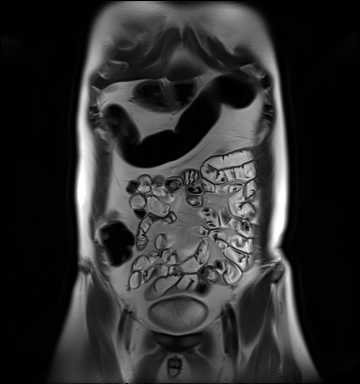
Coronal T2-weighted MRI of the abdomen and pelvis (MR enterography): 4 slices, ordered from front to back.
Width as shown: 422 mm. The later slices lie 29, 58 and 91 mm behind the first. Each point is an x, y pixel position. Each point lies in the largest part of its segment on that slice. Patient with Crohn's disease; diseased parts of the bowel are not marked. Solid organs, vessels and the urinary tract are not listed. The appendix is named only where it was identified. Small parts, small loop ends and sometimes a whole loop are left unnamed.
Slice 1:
Stomach (154, 95), jejunum/ileum (246, 248), cecum (118, 242), transverse colon (156, 149).
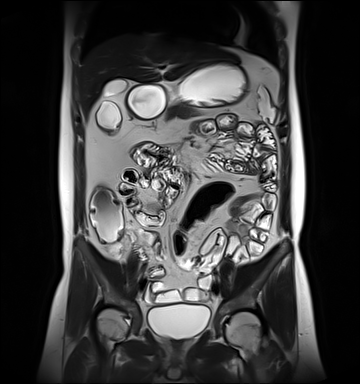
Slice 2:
Stomach (221, 84), jejunum/ileum (188, 264), cecum (107, 237), ascending colon (105, 210), transverse colon (108, 117), descending colon (270, 113), sigmoid colon (209, 197).
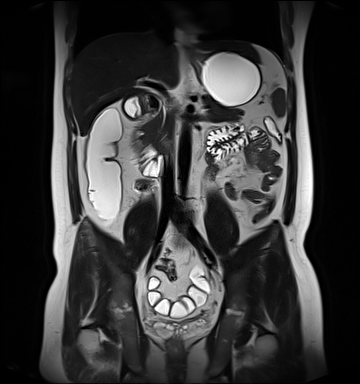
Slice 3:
Stomach (232, 80), duodenum (151, 164), jejunum/ileum (220, 136), ascending colon (103, 172), descending colon (270, 126), sigmoid colon (168, 266), rectum (170, 344).
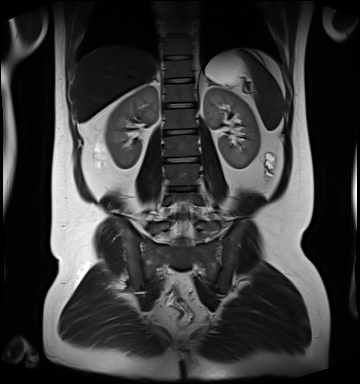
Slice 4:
Stomach (228, 69), ascending colon (97, 154), descending colon (270, 160), sigmoid colon (173, 293), rectum (187, 316).
In order along the tract: stomach on slices 1, 2, 3 and 4; duodenum on slice 3; jejunum/ileum on slices 1, 2 and 3; cecum on slices 1 and 2; ascending colon on slices 2, 3 and 4; transverse colon on slices 1 and 2; descending colon on slices 2, 3 and 4; sigmoid colon on slices 2, 3 and 4; rectum on slices 3 and 4.